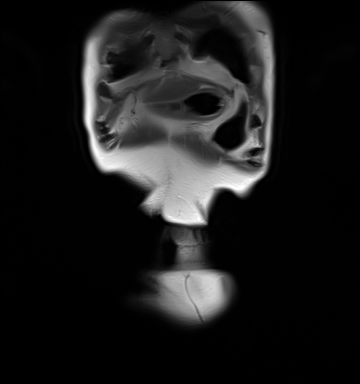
Bowel MRI (enterography), T2-weighted, coronal plane.
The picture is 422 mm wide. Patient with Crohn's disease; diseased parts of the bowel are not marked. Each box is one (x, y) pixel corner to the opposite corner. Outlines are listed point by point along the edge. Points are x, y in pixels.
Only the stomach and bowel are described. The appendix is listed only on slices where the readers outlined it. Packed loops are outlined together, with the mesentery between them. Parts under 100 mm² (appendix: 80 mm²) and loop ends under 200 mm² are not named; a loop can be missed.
This slice shows the stomach and the transverse colon on the patient's left.
The stomach occupies box (148, 88) to (224, 120).
The transverse colon is seen at outline 245,98 247,107 244,128 246,140 237,150 227,151 213,141 212,134 218,125 233,116 239,104.